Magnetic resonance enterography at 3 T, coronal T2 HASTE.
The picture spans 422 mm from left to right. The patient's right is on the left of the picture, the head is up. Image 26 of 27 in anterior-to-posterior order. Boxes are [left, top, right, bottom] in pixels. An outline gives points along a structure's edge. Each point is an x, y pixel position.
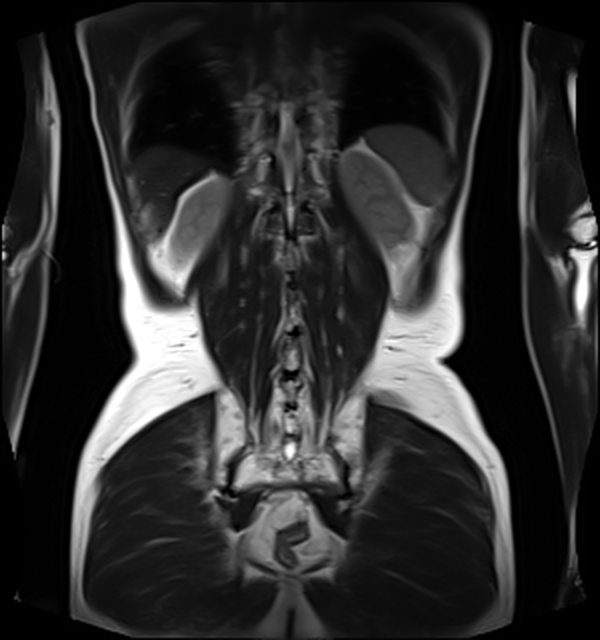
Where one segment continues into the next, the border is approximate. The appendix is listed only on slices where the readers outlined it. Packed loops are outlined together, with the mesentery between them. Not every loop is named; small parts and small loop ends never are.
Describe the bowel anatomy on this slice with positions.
The slice passes through the rectum.
The rectum is seen at box [272, 518, 311, 569].